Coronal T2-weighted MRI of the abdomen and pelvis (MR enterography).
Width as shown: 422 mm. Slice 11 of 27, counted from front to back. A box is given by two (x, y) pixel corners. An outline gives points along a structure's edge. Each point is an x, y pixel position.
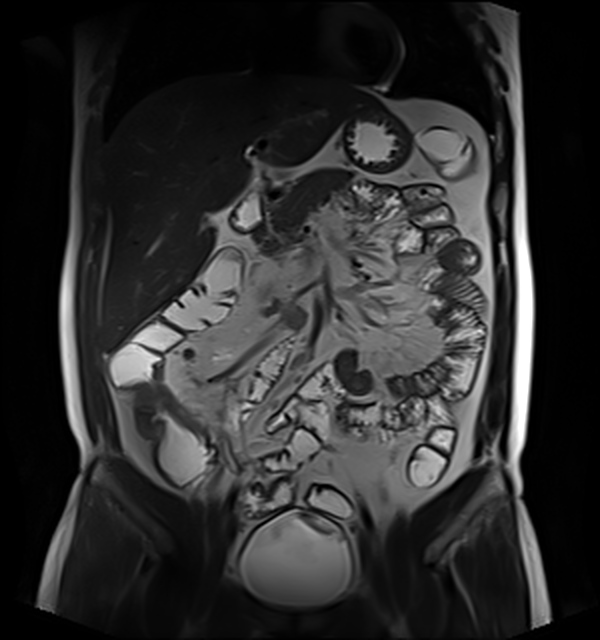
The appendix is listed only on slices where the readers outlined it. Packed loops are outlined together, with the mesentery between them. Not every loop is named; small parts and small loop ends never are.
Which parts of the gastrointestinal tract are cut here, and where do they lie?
The slice passes through the stomach on the patient's left, the duodenum on the patient's right, the small intestine on both sides of the midline, the appendix on the patient's right, the cecum on the patient's right, the ascending colon on the patient's right, the transverse colon on the patient's left, the descending colon on the patient's left and the sigmoid colon.
Stomach: box (340, 106)-(413, 173).
The duodenum occupies box (228, 188)-(265, 235).
The small intestine lies in 3 separate regions: outline (160, 372) (163, 372) (165, 385) (183, 404) (185, 415) (205, 428) (219, 444) (223, 467) (215, 479) (199, 489) (172, 487) (156, 471) (152, 459) (154, 444) (148, 438) (157, 438) (164, 429) (163, 423) (153, 433) (148, 433) (145, 427) (140, 433) (132, 425) (138, 414) (146, 418) (158, 415) (159, 409) (138, 405) (132, 396) (134, 388) (149, 384) (154, 374); outline (290, 306) (303, 308) (307, 312) (307, 321) (295, 334) (289, 361) (279, 381) (271, 388) (265, 401) (253, 412) (249, 421) (242, 421) (237, 428) (243, 436) (243, 445) (239, 449) (232, 449) (228, 428) (224, 423) (228, 384) (232, 378) (251, 372) (272, 346) (292, 333) (282, 323) (282, 312); outline (358, 178) (394, 186) (433, 182) (445, 188) (445, 201) (455, 214) (455, 227) (481, 252) (481, 269) (473, 276) (473, 281) (487, 298) (487, 309) (483, 314) (487, 337) (479, 371) (471, 393) (453, 406) (455, 413) (451, 419) (419, 431) (400, 431) (389, 443) (338, 437) (295, 472) (297, 497) (293, 505) (263, 519) (246, 519) (240, 503) (242, 490) (248, 482) (272, 479) (271, 475) (260, 475) (256, 460) (279, 450) (292, 429) (286, 427) (275, 435) (266, 435) (262, 427) (264, 420) (282, 405) (314, 368) (331, 360) (342, 348) (355, 348) (359, 352) (359, 367) (373, 374) (373, 391) (363, 399) (393, 404) (386, 378) (394, 374) (407, 376) (421, 370) (435, 360) (444, 347) (444, 330) (436, 327) (426, 313) (432, 296) (422, 289) (420, 283) (432, 254) (394, 255) (392, 242) (402, 225) (401, 215) (389, 221) (356, 221) (334, 207) (336, 194).
The appendix occupies outline (220, 434) (229, 438) (229, 447) (233, 450) (235, 461) (241, 464) (239, 475) (232, 473) (220, 457).
The cecum is seen at outline (116, 350) (129, 354) (142, 368) (151, 370) (153, 379) (133, 389) (114, 389) (108, 381) (106, 366) (110, 354).
The ascending colon occupies outline (222, 246) (237, 246) (245, 252) (247, 277) (239, 286) (235, 305) (221, 323) (190, 333) (165, 356) (163, 371) (159, 373) (142, 367) (129, 353) (118, 349) (144, 322) (173, 300) (202, 269) (204, 262).
Transverse colon: outline (430, 126) (453, 128) (460, 134) (469, 136) (473, 143) (448, 153) (441, 161) (432, 165) (420, 153) (414, 141) (418, 132).
The descending colon lies in 2 separate regions: outline (448, 422) (453, 422) (459, 430) (459, 437) (449, 459) (427, 443) (422, 443) (420, 435) (430, 426) (441, 426); outline (472, 144) (475, 146) (477, 159) (473, 171) (467, 177) (448, 181) (438, 175) (434, 167) (438, 162) (448, 154).
The sigmoid colon appears in 2 parts: box (304, 482)-(353, 519); box (406, 444)-(453, 489).